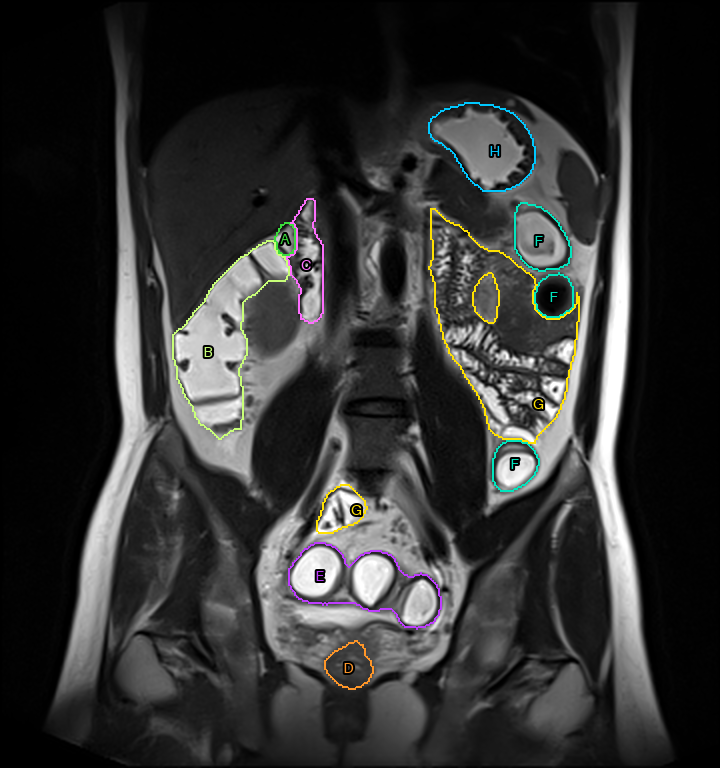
Coronal T2-weighted single-shot (HASTE) MR enterography, with lettered outlines.
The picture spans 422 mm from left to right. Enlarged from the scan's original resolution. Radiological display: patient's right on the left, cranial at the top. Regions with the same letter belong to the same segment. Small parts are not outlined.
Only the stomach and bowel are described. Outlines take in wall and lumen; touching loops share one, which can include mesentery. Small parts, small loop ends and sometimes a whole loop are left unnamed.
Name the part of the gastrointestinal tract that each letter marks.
A: transverse colon
B: ascending colon
C: duodenum
D: rectum
E: sigmoid colon
F: descending colon
G: small bowel
H: stomach